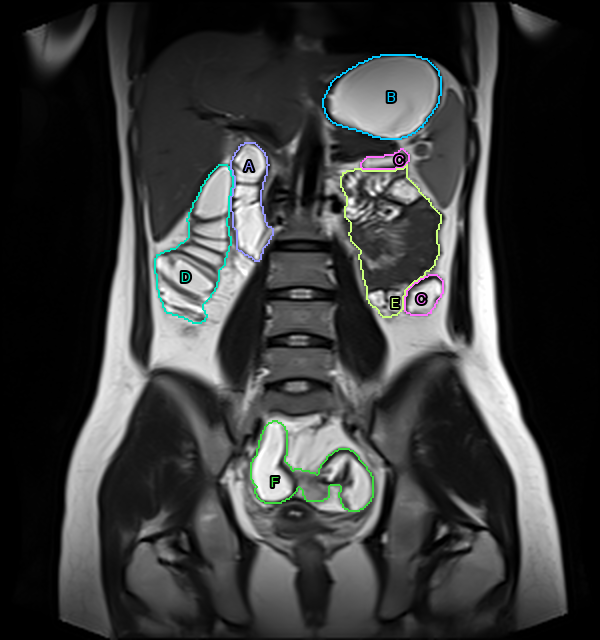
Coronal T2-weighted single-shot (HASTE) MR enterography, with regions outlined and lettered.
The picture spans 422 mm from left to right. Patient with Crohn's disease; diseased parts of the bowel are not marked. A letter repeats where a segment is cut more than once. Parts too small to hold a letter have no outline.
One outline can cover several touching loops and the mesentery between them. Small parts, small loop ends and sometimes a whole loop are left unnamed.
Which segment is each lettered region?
A: duodenum
B: stomach
C: descending colon
D: ascending colon
E: small bowel
F: sigmoid colon